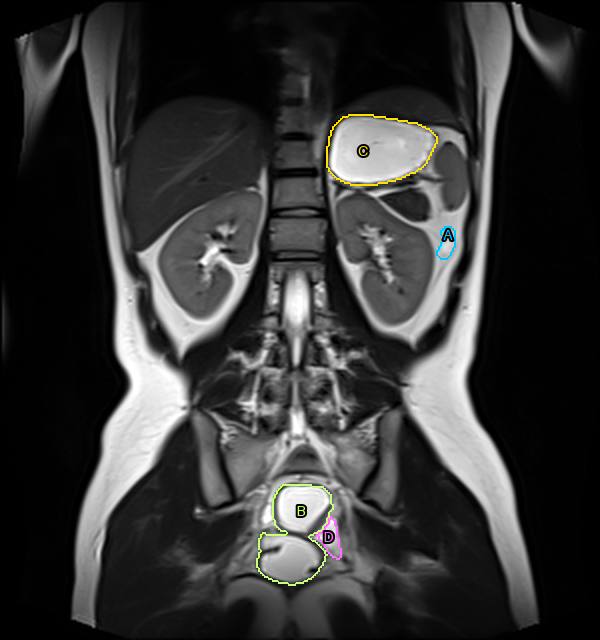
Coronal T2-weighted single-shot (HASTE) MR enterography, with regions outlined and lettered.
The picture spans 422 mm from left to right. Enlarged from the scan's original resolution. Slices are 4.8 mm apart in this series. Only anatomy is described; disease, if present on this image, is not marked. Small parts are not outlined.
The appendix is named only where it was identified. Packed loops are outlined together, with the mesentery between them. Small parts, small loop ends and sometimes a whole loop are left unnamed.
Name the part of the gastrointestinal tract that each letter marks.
A: descending colon
B: rectum
C: stomach
D: sigmoid colon